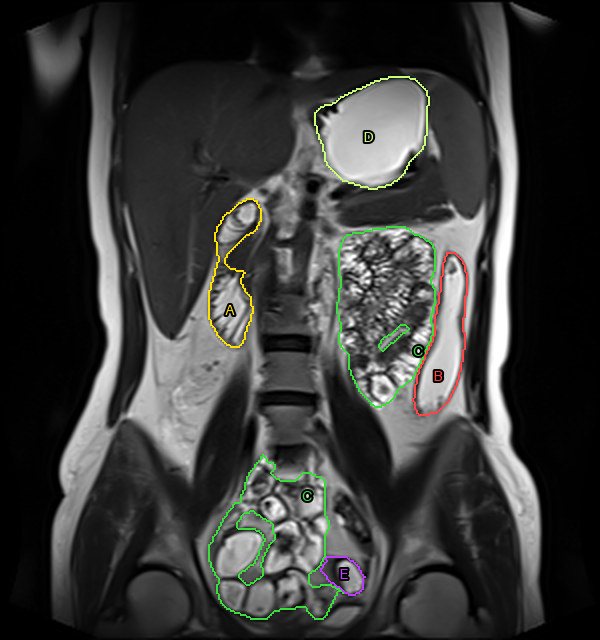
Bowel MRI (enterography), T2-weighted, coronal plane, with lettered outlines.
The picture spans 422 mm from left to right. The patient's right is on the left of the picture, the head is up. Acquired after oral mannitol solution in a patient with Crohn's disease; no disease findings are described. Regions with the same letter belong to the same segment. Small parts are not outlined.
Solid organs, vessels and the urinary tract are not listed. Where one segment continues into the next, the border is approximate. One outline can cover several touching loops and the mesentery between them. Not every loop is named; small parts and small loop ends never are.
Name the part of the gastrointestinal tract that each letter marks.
A: duodenum
B: descending colon
C: small intestine
D: stomach
E: sigmoid colon